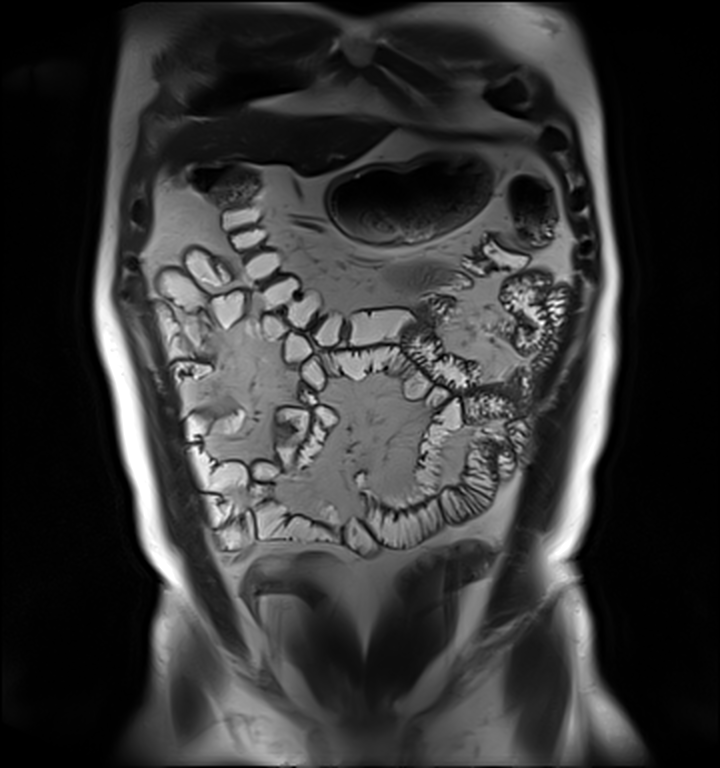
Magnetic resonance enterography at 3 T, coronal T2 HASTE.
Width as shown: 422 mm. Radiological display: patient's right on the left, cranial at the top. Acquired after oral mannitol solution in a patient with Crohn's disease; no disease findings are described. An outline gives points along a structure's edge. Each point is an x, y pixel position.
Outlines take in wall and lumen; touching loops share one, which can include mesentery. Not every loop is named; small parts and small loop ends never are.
The stomach occupies outline 430,150 471,152 491,166 491,199 467,223 421,243 378,247 348,239 328,219 324,190 332,178 370,162 403,164.
The small intestine occupies outline 192,244 225,258 242,282 259,286 259,297 268,308 279,306 287,323 300,332 309,330 311,341 322,350 328,346 338,350 387,346 410,327 406,308 415,308 420,301 422,290 412,275 414,270 424,264 463,270 473,278 473,285 455,294 455,313 435,331 448,352 479,362 482,384 501,382 530,361 498,333 498,326 508,317 498,301 504,278 526,258 528,268 549,270 556,282 571,288 573,301 561,328 561,353 553,379 533,410 533,437 525,463 497,490 493,505 485,513 463,525 448,525 409,549 382,549 373,557 360,557 339,543 306,545 276,539 256,541 237,559 218,551 186,455 182,418 188,410 202,404 222,410 241,406 247,419 239,437 226,437 214,429 205,438 205,449 218,460 239,458 249,462 271,458 274,410 296,403 298,374 284,365 279,343 266,341 245,323 238,323 213,336 217,348 213,373 199,381 174,383 156,323 152,282 162,266 177,266 184,248, excluding the area inside outline 372,374 395,378 404,400 421,402 429,410 411,472 413,491 384,503 370,493 368,472 358,469 351,479 363,500 361,515 342,519 331,503 317,517 290,511 274,495 278,478 311,466 340,423 340,412 324,403 320,394 334,378 363,382, outline 464,426 475,426 477,431 467,444 457,481 442,485 444,446 and outline 232,488 241,488 247,492 249,496 249,505 247,507 243,509 238,507 226,495 226,492.
Transverse colon, 2 separate parts: outline 222,164 239,164 259,172 263,182 257,196 263,212 261,223 269,234 269,243 283,254 279,269 293,272 302,296 308,295 308,288 315,288 322,308 346,314 368,306 391,306 392,310 401,306 409,316 409,327 387,345 355,349 328,345 322,349 312,341 309,329 300,331 288,323 279,305 268,307 260,297 260,286 242,277 242,260 230,249 218,223 220,210 186,181 194,168; outline 518,172 533,172 551,182 559,210 553,241 545,249 530,251 529,257 513,269 472,277 460,267 462,256 469,254 484,234 497,232 507,238 514,229 506,209 506,184.
Sigmoid colon, 2 separate parts: outline 310,550 327,550 341,562 321,582 329,590 329,599 325,603 306,603 287,595 264,595 259,600 261,619 254,623 242,593 250,562 260,556 299,556; outline 464,538 489,542 499,548 499,555 487,577 459,590 453,609 438,605 424,611 398,593 396,580 402,570 420,556.